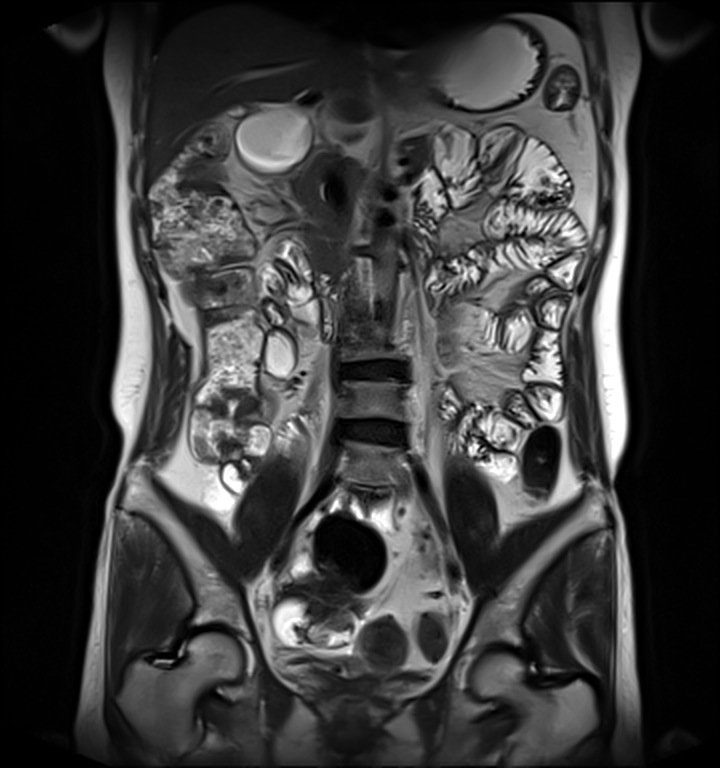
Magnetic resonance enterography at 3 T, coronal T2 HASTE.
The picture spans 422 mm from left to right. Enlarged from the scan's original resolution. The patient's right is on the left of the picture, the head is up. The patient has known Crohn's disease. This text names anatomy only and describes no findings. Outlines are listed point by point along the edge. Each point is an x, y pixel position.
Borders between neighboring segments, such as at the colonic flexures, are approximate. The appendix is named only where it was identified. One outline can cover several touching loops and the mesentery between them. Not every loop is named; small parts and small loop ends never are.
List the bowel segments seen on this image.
This slice shows the stomach on the left side, the duodenum on both sides, the small intestine (jejunum and ileum) on both sides, the cecum on the right side, the ascending colon on the right side, the descending colon on the left side and the sigmoid colon.
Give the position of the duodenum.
Outline 280,104 309,118 313,147 291,173 262,179 238,161 234,128 248,112; outline 320,276 329,276 332,282 343,280 343,295 333,312 335,337 331,343 324,343 320,337 320,306 316,301; outline 414,196 436,206 451,206 439,220 429,249 414,233.
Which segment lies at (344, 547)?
Sigmoid colon.
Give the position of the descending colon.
Outline 540,426 557,430 559,453 547,465 532,465 529,461 522,461 520,454 528,436; outline 562,64 575,68 579,74 581,95 571,111 558,113 546,109 542,92 554,68.
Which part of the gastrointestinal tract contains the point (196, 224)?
Ascending colon.
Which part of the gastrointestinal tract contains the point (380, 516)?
Small intestine (jejunum and ileum).